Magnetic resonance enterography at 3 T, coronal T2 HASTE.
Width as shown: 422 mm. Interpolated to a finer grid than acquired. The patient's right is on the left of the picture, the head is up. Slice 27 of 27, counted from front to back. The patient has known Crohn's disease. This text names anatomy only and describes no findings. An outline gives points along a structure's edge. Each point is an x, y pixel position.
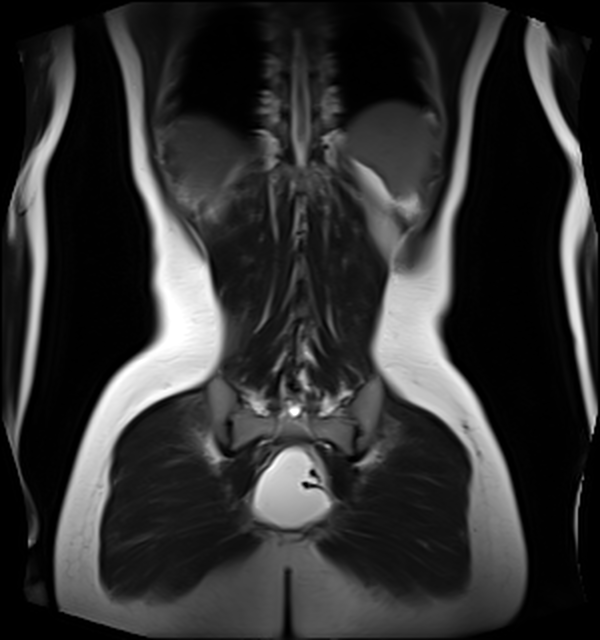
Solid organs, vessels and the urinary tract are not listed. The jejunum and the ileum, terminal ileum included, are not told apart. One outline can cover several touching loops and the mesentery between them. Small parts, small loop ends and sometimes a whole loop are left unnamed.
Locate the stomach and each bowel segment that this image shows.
Seen on this image: the rectum.
The rectum lies at outline (288, 446) (299, 446) (313, 458) (321, 485) (333, 500) (333, 507) (325, 519) (299, 531) (280, 531) (264, 525) (256, 521) (250, 511) (250, 496) (260, 470) (268, 465) (278, 450).